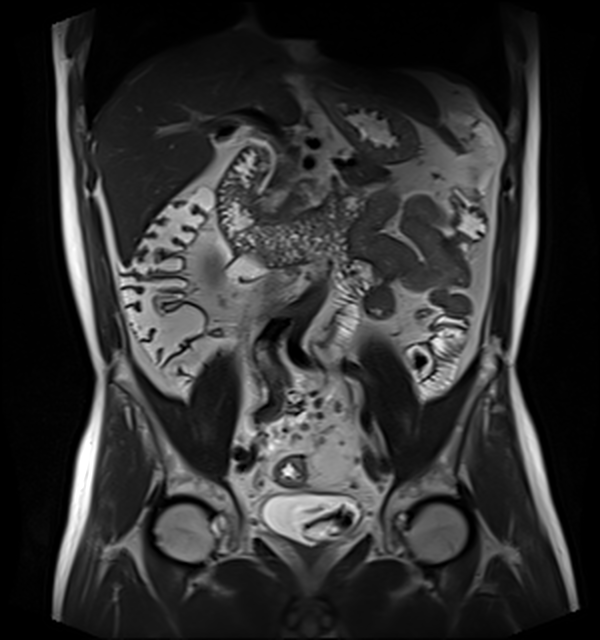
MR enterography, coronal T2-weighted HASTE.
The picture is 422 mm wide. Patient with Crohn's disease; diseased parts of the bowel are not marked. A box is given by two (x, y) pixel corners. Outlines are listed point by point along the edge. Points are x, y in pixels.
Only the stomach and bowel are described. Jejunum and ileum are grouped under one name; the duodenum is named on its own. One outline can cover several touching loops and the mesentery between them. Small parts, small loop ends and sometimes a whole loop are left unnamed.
Seen on this image: the stomach, the duodenum on both sides of the midline, the small bowel on both sides of the midline, the cecum on the patient's right, the ascending colon on the patient's right, the descending colon on the patient's left and the sigmoid colon.
Stomach: outline (314, 76) (322, 80) (337, 80) (366, 100) (407, 120) (419, 138) (417, 153) (405, 161) (386, 161) (366, 155) (336, 129) (314, 99) (310, 89).
The duodenum lies at outline (244, 146) (257, 146) (261, 152) (261, 171) (253, 187) (243, 194) (245, 205) (260, 222) (289, 224) (292, 220) (305, 218) (328, 192) (349, 190) (363, 196) (363, 207) (349, 226) (345, 249) (339, 255) (328, 253) (297, 269) (276, 269) (253, 255) (238, 253) (226, 241) (216, 219) (216, 188) (230, 162).
Small bowel, 5 separate parts: outline (204, 332) (220, 336) (225, 332) (233, 343) (229, 349) (214, 355) (193, 378) (187, 389) (180, 389) (156, 364) (173, 358) (190, 340); outline (222, 240) (238, 254) (247, 254) (265, 262) (269, 266) (269, 273) (247, 283) (226, 279) (226, 246); outline (290, 390) (303, 390) (305, 394) (305, 425) (292, 429) (268, 451) (258, 443) (256, 434) (284, 411) (286, 394); outline (380, 190) (397, 194) (402, 202) (412, 194) (427, 194) (446, 214) (453, 216) (453, 229) (446, 227) (443, 235) (461, 234) (473, 242) (467, 251) (461, 252) (471, 268) (471, 285) (465, 293) (473, 309) (469, 317) (442, 313) (435, 303) (428, 301) (427, 291) (414, 293) (396, 281) (393, 284) (397, 304) (395, 313) (381, 321) (362, 315) (359, 325) (349, 336) (347, 347) (338, 349) (338, 328) (334, 321) (338, 306) (332, 276) (340, 261) (338, 256) (346, 249) (348, 230) (364, 207) (364, 198), not counting the area inside outline (398, 212) (399, 212) (399, 221) (397, 222) (397, 227) (399, 228) (399, 231) (410, 242) (413, 242) (421, 250) (421, 253) (425, 256) (425, 261) (422, 259) (422, 256) (415, 249) (412, 249) (405, 241) (402, 241) (401, 239) (398, 239) (397, 237) (394, 237) (393, 235) (390, 235) (389, 233) (384, 233) (382, 231) (384, 229) (384, 226); box (404, 326)-(467, 397).
The cecum lies at outline (184, 292) (191, 296) (194, 304) (207, 310) (207, 327) (201, 335) (190, 339) (179, 353) (165, 361) (154, 363) (138, 343) (128, 324) (139, 326) (150, 316) (163, 312) (170, 302) (181, 298).
The ascending colon occupies outline (202, 186) (213, 190) (215, 203) (195, 241) (183, 252) (185, 267) (179, 275) (187, 282) (187, 289) (181, 297) (170, 301) (163, 311) (150, 315) (139, 325) (130, 325) (120, 309) (120, 272) (130, 265) (136, 246) (154, 214) (174, 196).
Descending colon, 3 separate parts: outline (440, 314) (453, 314) (467, 318) (469, 320) (469, 341) (468, 334) (459, 325) (442, 325) (435, 333) (428, 333) (428, 322); outline (492, 170) (493, 177) (485, 186) (485, 193) (479, 200) (479, 205) (487, 216) (487, 233) (479, 241) (472, 241) (454, 229) (456, 212) (450, 203) (450, 192) (452, 188) (471, 190) (476, 182); outline (454, 110) (467, 112) (491, 128) (493, 137) (497, 140) (497, 149) (485, 135) (474, 133) (471, 127) (458, 123) (452, 117).
Sigmoid colon: box (272, 454)-(307, 489).